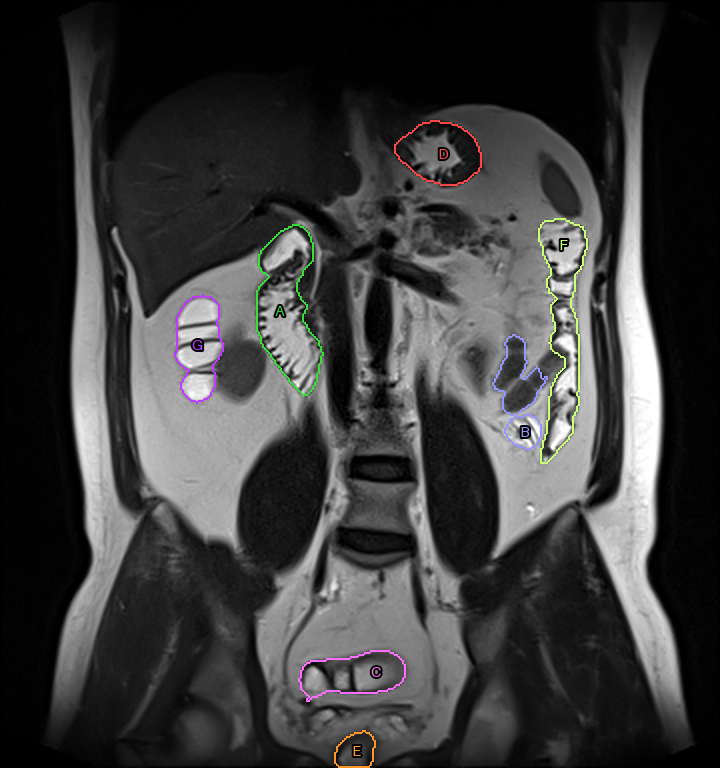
Coronal T2-weighted single-shot (HASTE) MR enterography, with regions outlined and lettered.
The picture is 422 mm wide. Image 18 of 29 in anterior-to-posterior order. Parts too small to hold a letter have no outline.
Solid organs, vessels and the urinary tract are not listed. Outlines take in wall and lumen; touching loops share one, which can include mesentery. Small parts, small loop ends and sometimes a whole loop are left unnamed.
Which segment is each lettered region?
A: duodenum
B: small intestine
C: sigmoid colon
D: stomach
E: rectum
F: descending colon
G: ascending colon